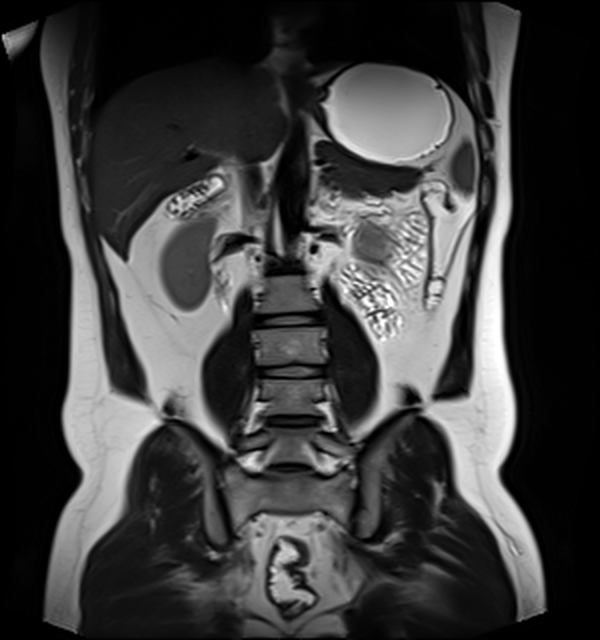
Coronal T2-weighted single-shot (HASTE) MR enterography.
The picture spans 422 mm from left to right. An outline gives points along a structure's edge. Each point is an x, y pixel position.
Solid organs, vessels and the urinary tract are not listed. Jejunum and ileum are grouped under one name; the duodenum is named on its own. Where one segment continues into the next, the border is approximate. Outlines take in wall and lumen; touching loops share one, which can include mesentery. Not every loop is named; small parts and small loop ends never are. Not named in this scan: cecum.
Seen on this image: the stomach on the patient's left, the duodenum on the patient's right, the small intestine on the patient's left, the descending colon on the patient's left, the sigmoid colon and the rectum.
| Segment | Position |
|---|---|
| stomach | outline 362,62 403,64 435,76 449,92 455,112 447,141 415,161 382,165 354,155 328,137 318,123 318,102 328,82 338,72 |
| duodenum | outline 212,172 219,172 227,178 227,189 187,219 168,217 164,207 166,198; outline 220,268 225,270 229,282 225,311 218,307 218,300 214,297 214,278 |
| small intestine | outline 366,198 379,198 389,204 394,222 410,212 419,212 427,228 423,271 413,287 399,290 397,311 403,318 403,325 397,335 385,343 376,339 364,319 364,312 342,291 340,283 340,272 348,264 355,264 370,274 396,283 390,271 394,251 390,230 387,225 362,213 360,206 |
| descending colon | outline 428,180 443,180 452,190 469,192 477,198 477,209 459,240 447,274 443,299 431,313 422,309 424,246 428,228 420,213 418,199 422,184 |
| sigmoid colon | outline 278,536 293,536 303,540 307,547 300,545 293,557 286,557 272,545 |
| rectum | outline 272,546 286,558 293,558 300,546 305,546 309,552 309,563 301,571 307,583 319,594 319,601 293,621 284,621 264,593 264,570 |